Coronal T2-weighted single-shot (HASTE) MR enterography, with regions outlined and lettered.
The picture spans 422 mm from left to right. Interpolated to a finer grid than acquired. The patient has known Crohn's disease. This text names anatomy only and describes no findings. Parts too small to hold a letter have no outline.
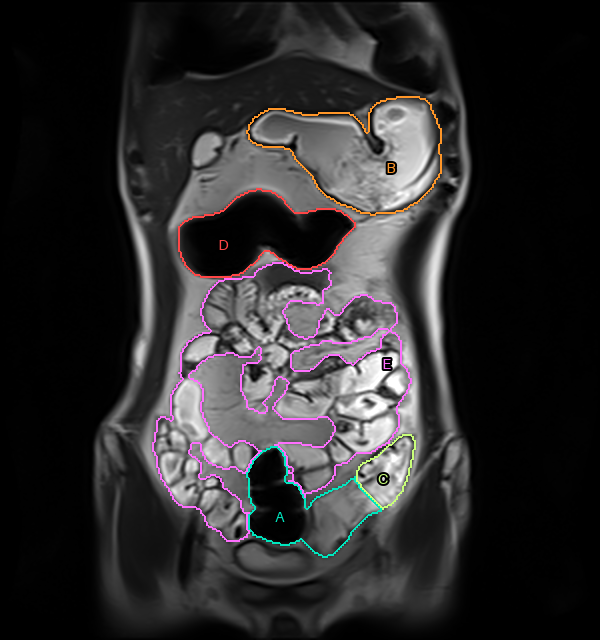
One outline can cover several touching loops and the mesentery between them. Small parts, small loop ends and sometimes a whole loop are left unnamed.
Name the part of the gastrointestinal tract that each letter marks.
A: sigmoid colon
B: stomach
C: descending colon
D: transverse colon
E: small intestine (jejunum and ileum)